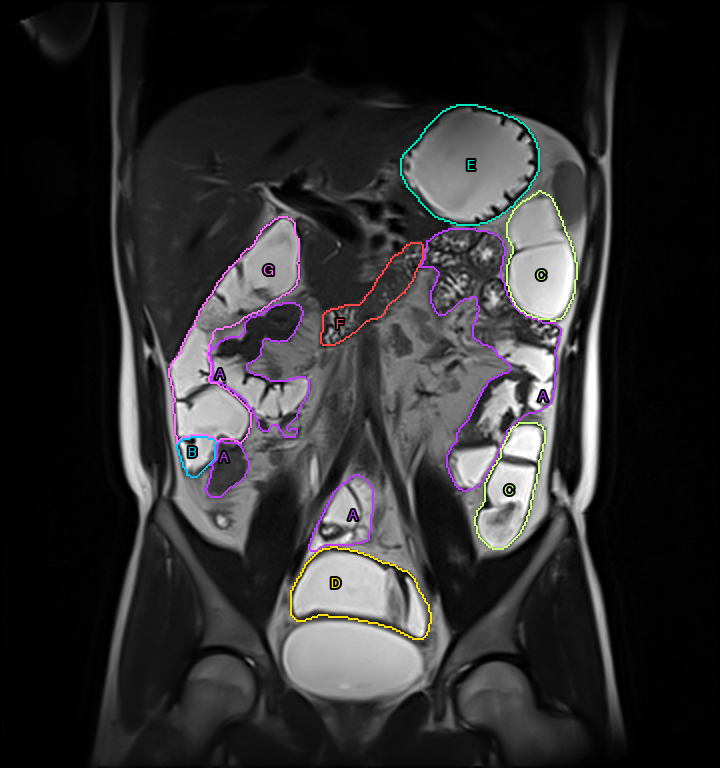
Coronal T2-weighted single-shot (HASTE) MR enterography, with lettered outlines.
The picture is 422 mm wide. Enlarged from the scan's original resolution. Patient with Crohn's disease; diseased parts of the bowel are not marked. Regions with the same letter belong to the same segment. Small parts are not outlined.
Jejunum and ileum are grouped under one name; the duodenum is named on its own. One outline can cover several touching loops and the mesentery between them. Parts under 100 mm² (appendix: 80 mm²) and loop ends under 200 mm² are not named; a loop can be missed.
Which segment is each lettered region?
A: small intestine
B: cecum
C: descending colon
D: sigmoid colon
E: stomach
F: duodenum
G: ascending colon